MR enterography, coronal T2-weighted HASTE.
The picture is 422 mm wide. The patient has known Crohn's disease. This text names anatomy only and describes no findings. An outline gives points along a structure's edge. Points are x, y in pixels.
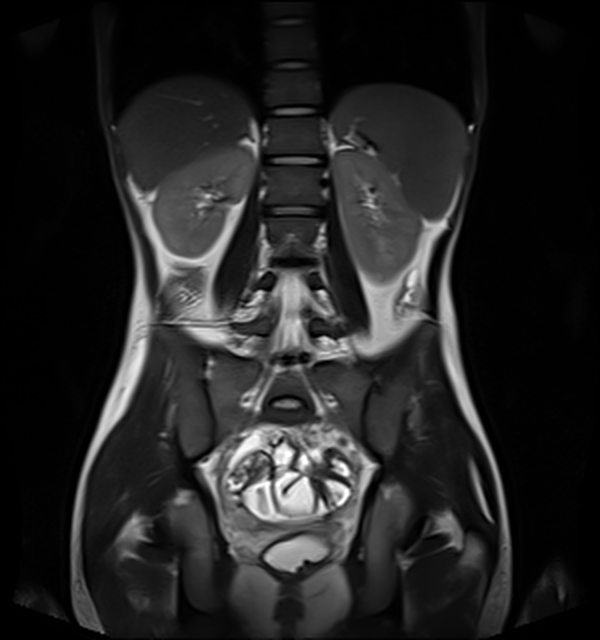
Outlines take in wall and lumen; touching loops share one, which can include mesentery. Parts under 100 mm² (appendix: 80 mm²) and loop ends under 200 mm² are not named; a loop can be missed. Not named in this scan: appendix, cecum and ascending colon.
Seen on this image: the small bowel on both sides of the midline, the descending colon to the left of the midline, the sigmoid colon to the left of the midline and the rectum.
The small bowel appears in 2 parts: outline 194,270 203,274 203,293 199,301 193,307 186,305 177,313 172,313 164,299 166,282 170,278 185,280; outline 256,430 264,438 281,430 300,446 321,450 325,469 349,484 345,503 319,519 299,523 268,523 242,507 238,498 228,493 224,474 232,450 242,438.
The descending colon occupies outline 410,270 417,272 413,307 405,317 398,317 396,302 404,285 404,278.
Sigmoid colon: outline 328,448 339,450 347,460 347,469 351,474 351,493 347,479 326,469 324,452.
The rectum lies at outline 300,530 321,534 331,544 329,557 297,575 278,573 260,561 258,556 264,546 280,536.